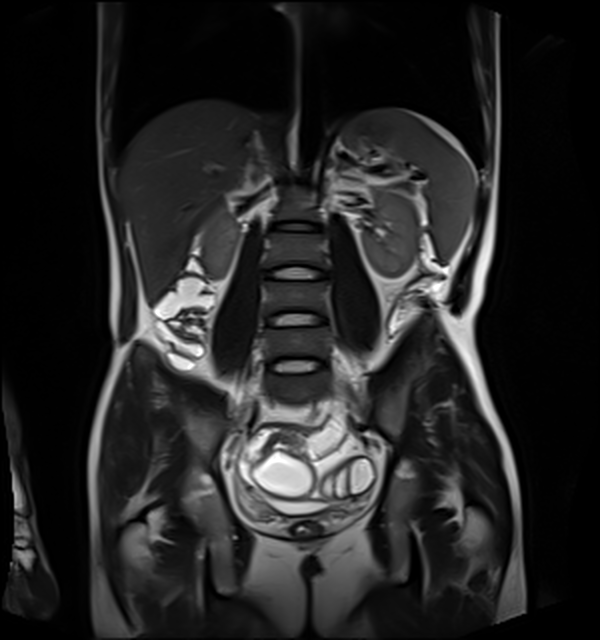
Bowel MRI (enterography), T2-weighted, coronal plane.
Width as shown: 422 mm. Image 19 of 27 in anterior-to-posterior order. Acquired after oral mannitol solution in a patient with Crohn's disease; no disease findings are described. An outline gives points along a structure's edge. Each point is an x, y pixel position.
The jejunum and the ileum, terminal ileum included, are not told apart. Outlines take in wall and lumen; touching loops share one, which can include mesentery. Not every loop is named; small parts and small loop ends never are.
This slice shows the small intestine, the ascending colon on the patient's right, the descending colon on the patient's left, the sigmoid colon on both sides of the midline and the rectum.
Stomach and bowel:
- Small intestine: outline 328,416 337,416 343,422 345,433 341,445 322,455 319,461 310,461 301,449 294,449 283,441 272,441 269,451 263,454 263,459 257,461 248,461 240,451 240,446 264,422 285,422 306,428 319,428
- Ascending colon: outline 194,244 199,244 199,261 215,292 215,305 207,313 190,309 171,318 169,325 176,334 183,336 184,340 201,342 205,350 191,369 176,369 166,357 168,348 158,339 152,306 182,273
- Descending colon: outline 418,204 425,204 427,208 429,231 437,259 447,266 447,277 437,289 414,295 405,304 401,325 390,335 386,329 388,310 404,286 418,275
- Sigmoid colon: outline 272,450 295,450 311,462 317,483 309,495 301,499 280,499 256,485 248,468 252,462 263,460 264,454; outline 350,456 367,456 373,460 377,472 373,487 359,497 324,497 320,493 320,484 326,472
- Rectum: outline 300,520 313,520 323,526 321,537 313,541 300,541 292,537 288,528